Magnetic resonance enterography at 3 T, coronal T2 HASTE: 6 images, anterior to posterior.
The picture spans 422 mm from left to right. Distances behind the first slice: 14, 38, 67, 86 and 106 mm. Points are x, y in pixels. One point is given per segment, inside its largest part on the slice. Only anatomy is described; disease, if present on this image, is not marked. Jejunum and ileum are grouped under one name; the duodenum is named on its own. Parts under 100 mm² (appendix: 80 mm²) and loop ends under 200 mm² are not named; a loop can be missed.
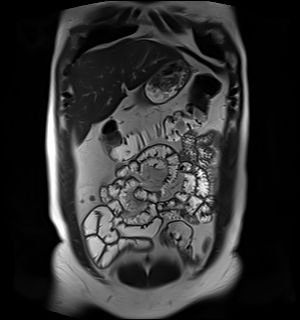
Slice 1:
Stomach (168, 82), small intestine (203, 187), transverse colon (205, 86), sigmoid colon (178, 231).
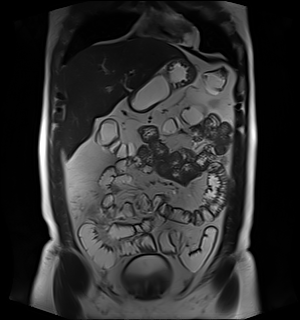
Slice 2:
Stomach (180, 72), small intestine (211, 181), transverse colon (108, 135), sigmoid colon (193, 260).
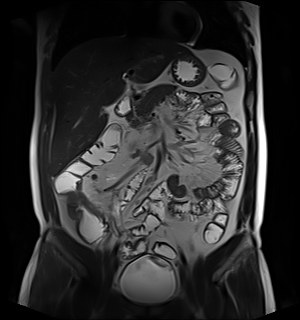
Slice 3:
Stomach (188, 70), duodenum (124, 107), small intestine (233, 186), appendix (113, 226), cecum (62, 186), ascending colon (103, 150), transverse colon (217, 71), descending colon (230, 82), sigmoid colon (212, 233).
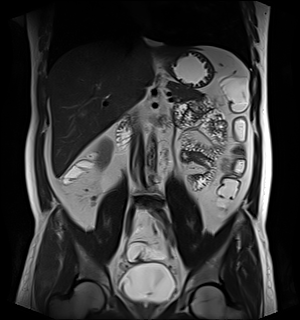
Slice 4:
Stomach (193, 69), duodenum (123, 133), small intestine (200, 181), ascending colon (78, 168), descending colon (230, 184), sigmoid colon (137, 251).
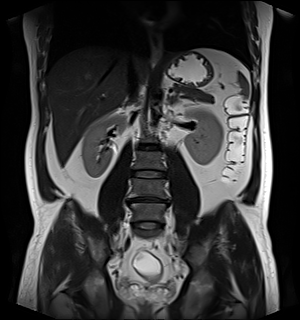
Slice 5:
Stomach (192, 69), descending colon (237, 106), rectum (146, 264).
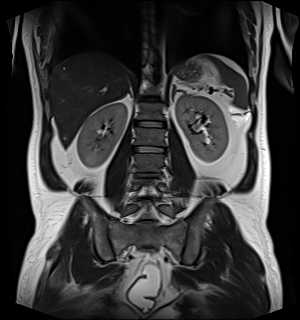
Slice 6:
Stomach (191, 72), descending colon (239, 116), rectum (142, 294).
In order along the tract: stomach (slices 1, 2, 3, 4, 5 and 6); duodenum (slices 3 and 4); small intestine (slices 1, 2, 3 and 4); appendix (slice 3); cecum (slice 3); ascending colon (slices 3 and 4); transverse colon (slices 1, 2 and 3); descending colon (slices 3, 4, 5 and 6); sigmoid colon (slices 1, 2, 3 and 4); rectum (slices 5 and 6).